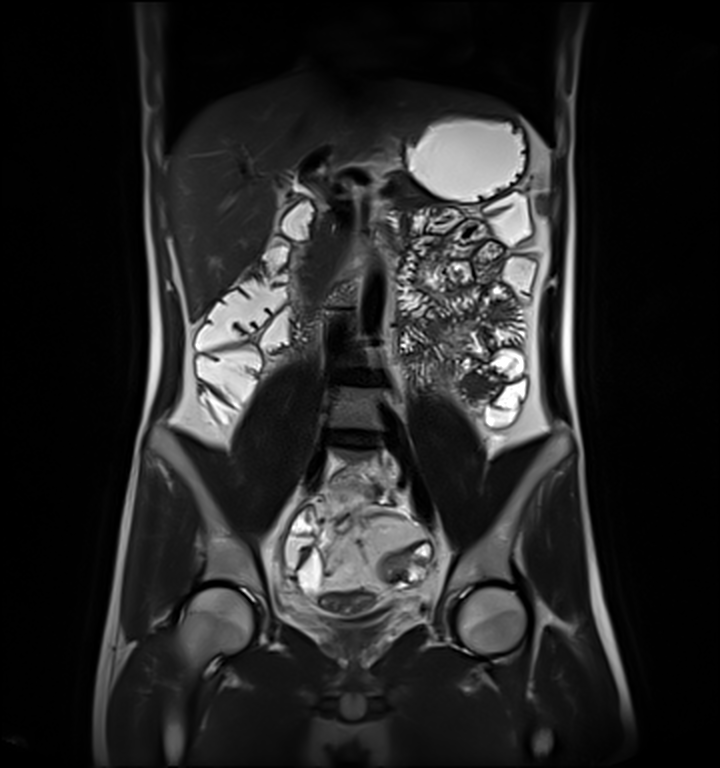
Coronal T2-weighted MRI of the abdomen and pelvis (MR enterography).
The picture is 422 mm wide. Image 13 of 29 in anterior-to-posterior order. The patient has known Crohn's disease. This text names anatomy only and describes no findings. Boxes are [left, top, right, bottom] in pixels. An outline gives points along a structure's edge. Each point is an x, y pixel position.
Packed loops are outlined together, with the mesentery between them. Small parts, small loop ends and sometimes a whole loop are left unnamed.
This slice shows the stomach on the left side, the duodenum on both sides, the small intestine (jejunum and ileum) on both sides, the ascending colon on the right side, the transverse colon on the left side and the descending colon on the left side.
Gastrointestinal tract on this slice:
- Stomach: box [402, 114, 529, 205]
- Duodenum: box [278, 196, 317, 243]; outline 340,280 351,280 355,284 353,305 336,311 317,337 296,345 296,304 302,308 321,306 332,286; outline 388,210 417,210 399,265 384,261 384,254 372,239 376,224
- Small intestine (jejunum and ileum): outline 284,306 293,308 293,341 301,347 290,347 270,357 262,351 256,338; outline 306,504 315,508 327,536 321,548 327,572 323,591 348,596 356,592 373,592 379,596 377,607 351,615 334,615 320,607 313,597 302,593 284,573 280,544 292,514; box [374, 484, 399, 509]; box [378, 538, 435, 589]; outline 444,204 485,220 493,239 505,248 499,277 523,306 527,320 523,346 527,375 504,383 479,407 466,405 449,383 416,387 408,379 398,351 394,272 410,247 410,228 418,208
- Ascending colon: outline 278,234 291,242 289,297 255,334 255,343 265,360 261,379 245,407 227,425 210,425 196,399 192,369 194,332 208,310 236,285 250,264 258,261 266,242
- Transverse colon: outline 510,190 527,194 531,204 529,213 510,219 501,227 488,225 480,213 482,206
- Descending colon: outline 522,376 529,378 527,397 513,425 504,429 496,441 494,432 484,423 484,408 508,382; outline 530,210 535,226 531,251 537,254 537,273 531,301 522,305 502,281 502,266 512,250 492,233 490,226 501,228 510,220 527,216